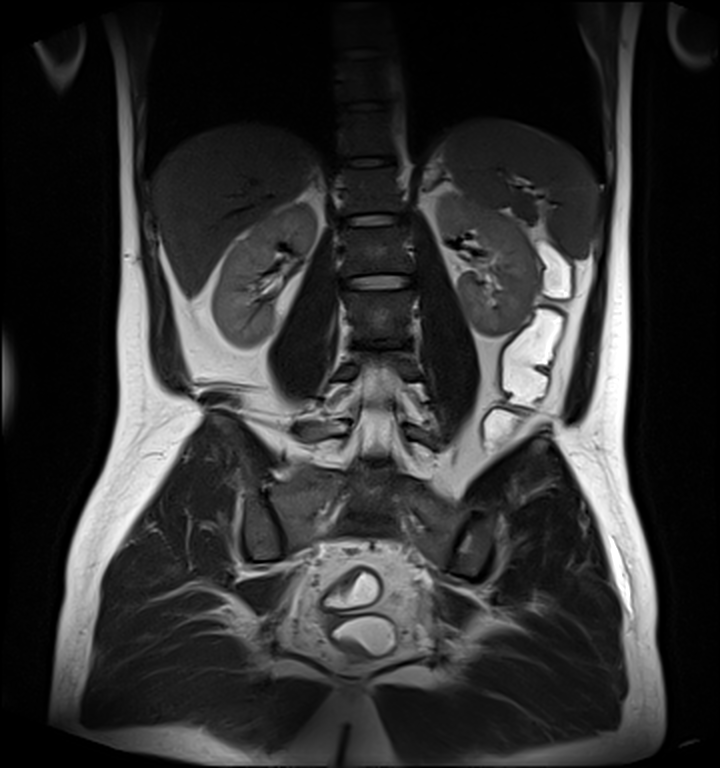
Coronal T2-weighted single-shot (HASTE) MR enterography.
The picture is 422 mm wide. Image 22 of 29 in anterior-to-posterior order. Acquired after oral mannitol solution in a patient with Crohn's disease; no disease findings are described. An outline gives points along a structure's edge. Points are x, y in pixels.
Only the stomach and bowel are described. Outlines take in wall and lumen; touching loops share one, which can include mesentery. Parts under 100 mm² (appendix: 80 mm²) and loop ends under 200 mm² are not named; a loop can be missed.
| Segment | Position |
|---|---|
| descending colon | outline 538,238 549,240 573,262 575,295 561,304 567,312 567,325 555,354 545,399 513,435 486,449 478,426 484,412 500,401 496,385 498,350 542,301 538,291 542,264 534,249 534,240 |
| rectum | outline 358,566 371,568 383,586 377,603 363,611 389,616 399,632 397,649 383,659 354,661 338,651 324,633 324,614 318,609 320,596 342,574 |